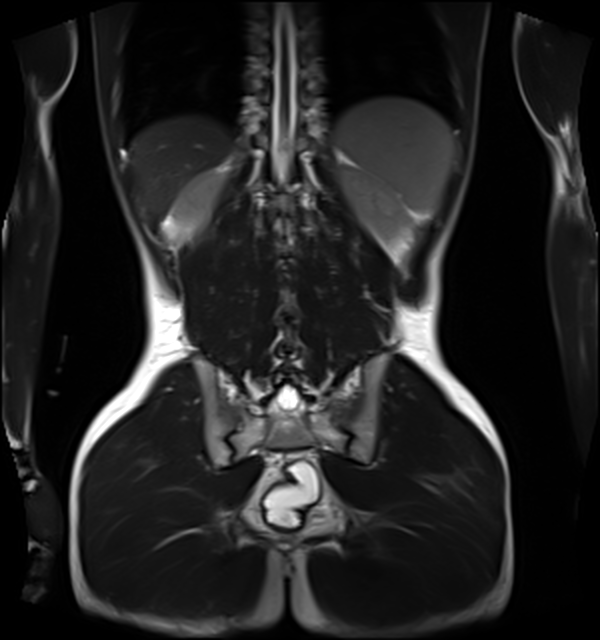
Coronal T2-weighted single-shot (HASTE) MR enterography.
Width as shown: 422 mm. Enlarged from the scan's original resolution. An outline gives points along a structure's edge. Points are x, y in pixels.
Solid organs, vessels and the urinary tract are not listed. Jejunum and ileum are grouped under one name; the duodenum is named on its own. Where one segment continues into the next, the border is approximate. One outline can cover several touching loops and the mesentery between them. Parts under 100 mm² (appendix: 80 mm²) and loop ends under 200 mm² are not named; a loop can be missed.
Sigmoid colon: outline (296, 458) (305, 458) (305, 459) (300, 459) (297, 462) (299, 464) (299, 467) (295, 471) (292, 471) (291, 473) (288, 473) (287, 471) (280, 471) (282, 464) (285, 464) (290, 460) (295, 460).
The rectum is seen at outline (300, 460) (309, 460) (317, 468) (323, 484) (323, 497) (309, 510) (301, 531) (278, 533) (264, 525) (258, 500) (272, 482) (282, 477) (282, 472) (295, 472) (300, 467).